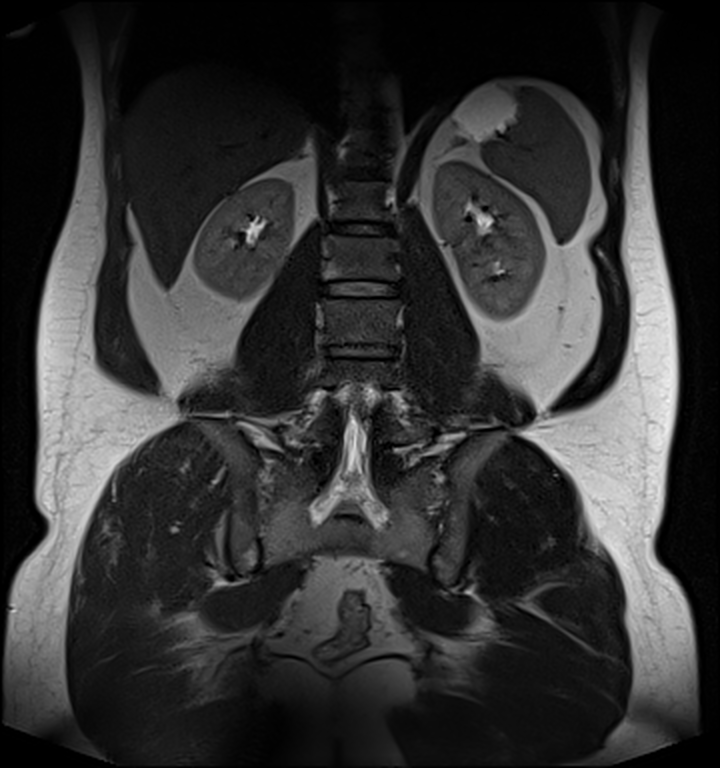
Coronal T2-weighted single-shot (HASTE) MR enterography.
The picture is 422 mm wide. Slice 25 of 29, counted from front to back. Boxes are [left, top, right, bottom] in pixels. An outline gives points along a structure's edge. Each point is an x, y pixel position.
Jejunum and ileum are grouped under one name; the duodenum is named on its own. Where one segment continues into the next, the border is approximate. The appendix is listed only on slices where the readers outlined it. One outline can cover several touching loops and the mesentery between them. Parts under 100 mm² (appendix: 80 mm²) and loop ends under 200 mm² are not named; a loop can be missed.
{"stomach": "box [450, 80, 519, 143]", "rectum": "outline 346,590 365,592 371,606 371,643 363,651 328,667 312,657 312,648 338,631 340,620 336,606"}